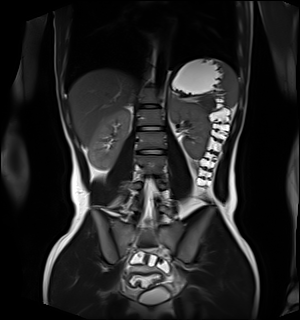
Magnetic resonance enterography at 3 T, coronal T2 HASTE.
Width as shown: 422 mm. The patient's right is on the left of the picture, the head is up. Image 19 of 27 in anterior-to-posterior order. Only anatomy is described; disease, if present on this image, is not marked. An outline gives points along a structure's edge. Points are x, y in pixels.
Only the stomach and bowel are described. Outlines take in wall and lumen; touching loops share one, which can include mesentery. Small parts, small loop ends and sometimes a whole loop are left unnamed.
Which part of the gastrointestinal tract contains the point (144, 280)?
Small intestine.
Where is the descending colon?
Outline 217,96 223,97 225,106 231,111 230,131 223,143 213,169 211,185 203,195 198,196 196,184 197,168 199,166 198,162 205,151 209,131 211,128 211,123 207,117 215,107 215,98.
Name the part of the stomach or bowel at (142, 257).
Sigmoid colon.
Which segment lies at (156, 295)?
Rectum.
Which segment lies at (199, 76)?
Stomach.
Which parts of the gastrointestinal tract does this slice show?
The slice passes through the stomach to the left of the midline, the small intestine, the descending colon to the left of the midline, the sigmoid colon on both sides of the midline and the rectum.